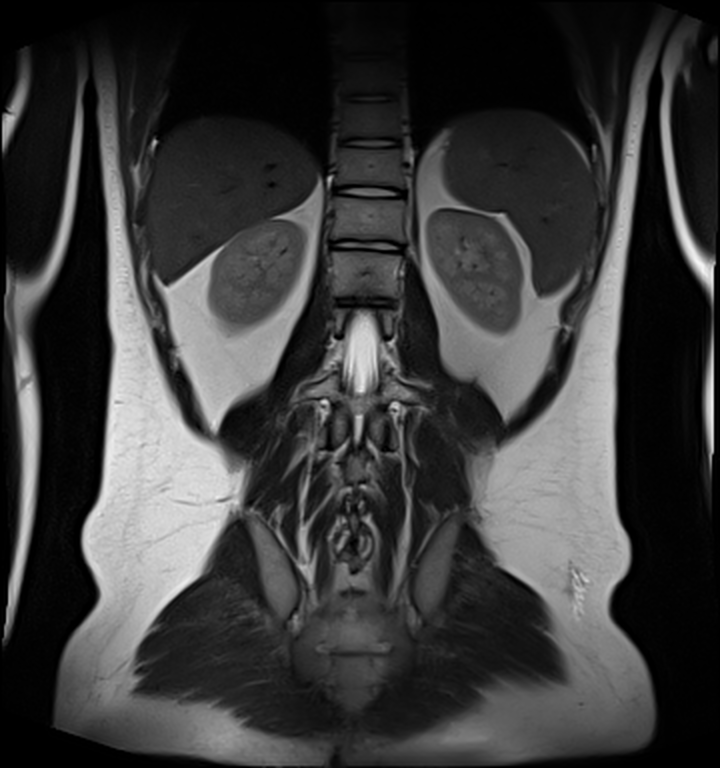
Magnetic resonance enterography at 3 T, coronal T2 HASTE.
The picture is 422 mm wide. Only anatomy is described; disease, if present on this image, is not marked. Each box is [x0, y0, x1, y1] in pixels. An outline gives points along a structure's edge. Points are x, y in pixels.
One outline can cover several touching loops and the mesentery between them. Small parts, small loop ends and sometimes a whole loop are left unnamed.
This image shows no part of the stomach, small intestine, colon or rectum.